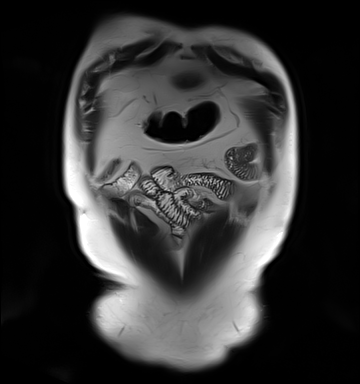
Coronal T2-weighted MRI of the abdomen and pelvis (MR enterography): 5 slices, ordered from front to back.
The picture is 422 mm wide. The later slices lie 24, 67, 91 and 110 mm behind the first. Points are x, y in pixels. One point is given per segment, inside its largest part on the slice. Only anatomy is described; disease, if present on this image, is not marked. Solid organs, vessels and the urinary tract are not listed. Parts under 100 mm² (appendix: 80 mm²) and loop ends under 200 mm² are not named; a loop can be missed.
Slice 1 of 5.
Stomach (186, 80), small intestine (jejunum and ileum) (129, 184), transverse colon (202, 120).
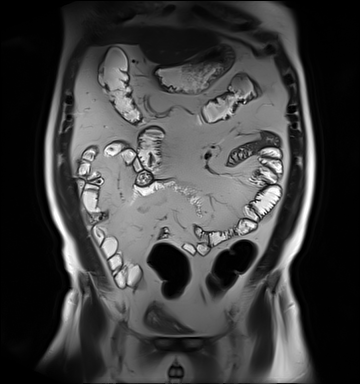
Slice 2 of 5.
Stomach (192, 77), small intestine (jejunum and ileum) (276, 191), transverse colon (113, 75), sigmoid colon (229, 265).
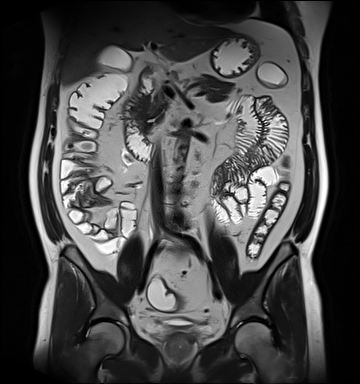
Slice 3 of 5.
Stomach (234, 56), duodenum (139, 146), small intestine (jejunum and ileum) (260, 172), appendix (89, 184), cecum (73, 196), ascending colon (86, 105), descending colon (270, 75), sigmoid colon (161, 298).
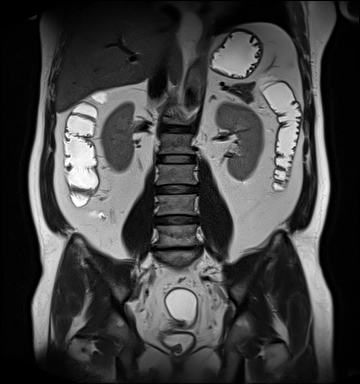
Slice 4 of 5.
Stomach (236, 58), cecum (79, 198), ascending colon (80, 170), descending colon (280, 98), sigmoid colon (182, 303), rectum (181, 343).
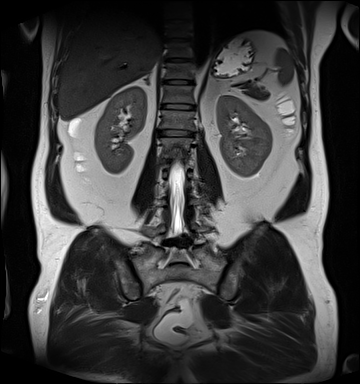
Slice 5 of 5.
Stomach (237, 58), ascending colon (80, 160), descending colon (285, 107), sigmoid colon (182, 301), rectum (170, 330).
Summary: stomach on slices 1, 2, 3, 4 and 5; duodenum on slice 3; small intestine (jejunum and ileum) on slices 1, 2 and 3; appendix on slice 3; cecum on slices 3 and 4; ascending colon on slices 3, 4 and 5; transverse colon on slices 1 and 2; descending colon on slices 3, 4 and 5; sigmoid colon on slices 2, 3, 4 and 5; rectum on slices 4 and 5.